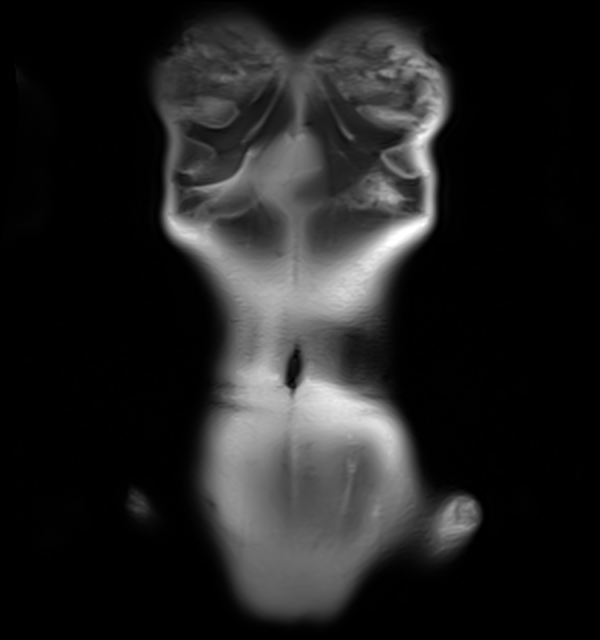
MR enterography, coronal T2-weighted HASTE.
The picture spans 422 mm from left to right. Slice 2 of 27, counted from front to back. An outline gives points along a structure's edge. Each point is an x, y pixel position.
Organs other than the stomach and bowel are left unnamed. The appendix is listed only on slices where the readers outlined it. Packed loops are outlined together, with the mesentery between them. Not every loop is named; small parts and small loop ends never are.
The stomach occupies outline 342,170 357,170 357,175 345,187 331,195 322,193 307,199 298,197 304,188.